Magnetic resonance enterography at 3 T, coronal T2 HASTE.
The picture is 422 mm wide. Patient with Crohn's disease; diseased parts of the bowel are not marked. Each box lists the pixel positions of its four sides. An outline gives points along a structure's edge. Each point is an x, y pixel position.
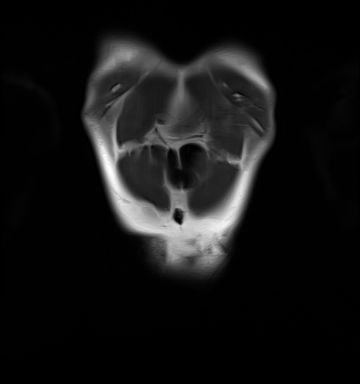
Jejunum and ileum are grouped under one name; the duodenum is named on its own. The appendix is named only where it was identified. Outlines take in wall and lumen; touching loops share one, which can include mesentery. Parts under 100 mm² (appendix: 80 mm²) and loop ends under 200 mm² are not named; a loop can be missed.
Seen on this image: the transverse colon.
{"transverse colon": "box left=167, top=143, right=205, bottom=188; box left=232, top=93, right=243, bottom=104"}